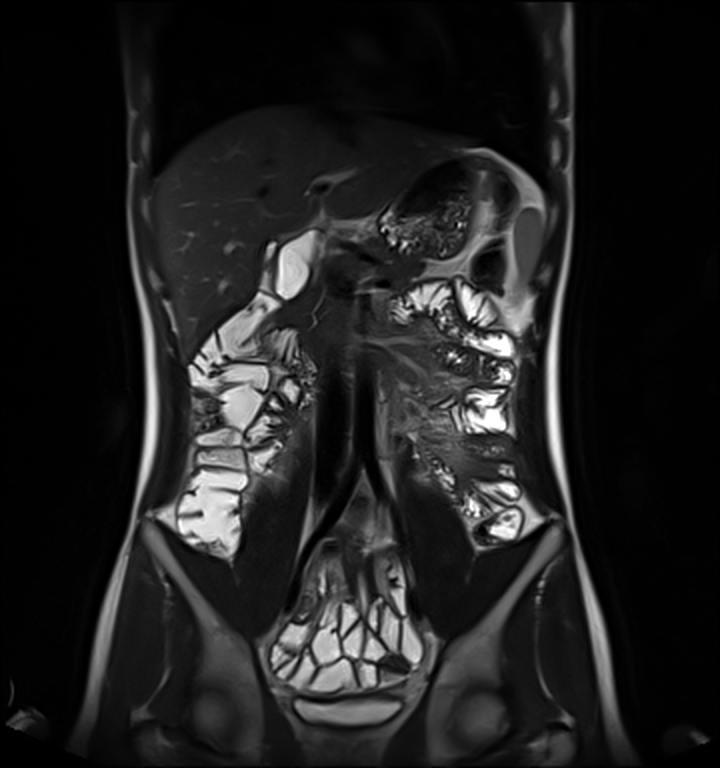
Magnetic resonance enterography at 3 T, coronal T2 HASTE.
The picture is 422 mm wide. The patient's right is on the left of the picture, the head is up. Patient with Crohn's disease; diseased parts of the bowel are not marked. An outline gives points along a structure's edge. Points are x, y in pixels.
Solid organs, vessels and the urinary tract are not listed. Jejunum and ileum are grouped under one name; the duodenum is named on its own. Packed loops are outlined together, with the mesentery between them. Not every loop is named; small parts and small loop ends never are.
Seen on this image: the stomach, the duodenum on both sides of the midline, the small intestine on both sides of the midline, the cecum on the patient's right, the ascending colon on the patient's right, the transverse colon on both sides of the midline, the descending colon on the patient's left and the sigmoid colon.
{"stomach": "outline (456, 154) (475, 156) (473, 163) (479, 168) (467, 190) (475, 209) (465, 249) (451, 259) (422, 259) (394, 251) (378, 231) (376, 220) (380, 212) (401, 198) (426, 168)", "duodenum": "outline (272, 318) (299, 330) (303, 355) (319, 362) (315, 379) (309, 373) (303, 379) (292, 375) (258, 355) (256, 336); outline (306, 228) (323, 230) (325, 239) (321, 257) (315, 262) (311, 281) (303, 293) (293, 301) (278, 305) (270, 289) (274, 252) (284, 240); outline (406, 288) (401, 294) (401, 303) (415, 314) (415, 319) (405, 329) (394, 329) (382, 319) (382, 306) (392, 294)", "small intestine": "outline (280, 376) (293, 378) (304, 390) (313, 392) (315, 399) (307, 409) (293, 416) (291, 435) (285, 442) (285, 449) (277, 456) (273, 471) (269, 475) (256, 475) (248, 469) (244, 432) (260, 413) (268, 390) (276, 385); outline (390, 558) (399, 558) (407, 570) (407, 615) (425, 642) (419, 667) (393, 687) (361, 693) (320, 695) (296, 691) (276, 679) (268, 665) (268, 648) (296, 613) (302, 598) (316, 595) (318, 572) (327, 572) (334, 600) (345, 600) (356, 590) (363, 594) (372, 586) (385, 594); outline (454, 276) (465, 278) (472, 288) (485, 294) (486, 308) (490, 302) (495, 304) (501, 316) (497, 327) (511, 332) (517, 342) (517, 367) (507, 394) (507, 417) (513, 440) (511, 459) (517, 468) (521, 495) (517, 501) (481, 519) (466, 517) (426, 465) (430, 456) (437, 456) (456, 470) (464, 467) (462, 436) (434, 406) (452, 394) (461, 394) (470, 380) (438, 367) (437, 363) (424, 373) (413, 359) (394, 349) (398, 342) (405, 342) (432, 351) (440, 334) (429, 319) (420, 317) (414, 321) (416, 314) (402, 303) (402, 294) (418, 280)", "cecum": "outline (178, 518) (237, 518) (241, 520) (241, 541) (229, 557) (192, 547) (176, 529)", "ascending colon": "outline (258, 290) (271, 294) (279, 307) (263, 320) (255, 336) (255, 351) (228, 357) (217, 366) (217, 389) (213, 392) (213, 413) (222, 424) (241, 432) (247, 454) (249, 485) (243, 492) (241, 519) (176, 519) (174, 508) (190, 473) (194, 453) (186, 364) (200, 342)", "transverse colon": "outline (256, 350) (271, 370) (271, 385) (253, 421) (245, 431) (238, 431) (222, 423) (214, 413) (216, 370) (228, 358) (241, 358); outline (480, 172) (489, 174) (491, 191) (483, 201) (470, 201) (468, 190) (476, 174)", "descending colon": "outline (494, 236) (503, 238) (507, 244) (507, 277) (501, 284) (503, 295) (478, 287) (470, 279) (472, 258); outline (492, 160) (509, 172) (519, 194) (501, 231) (492, 229) (492, 178) (486, 171)", "sigmoid colon": "outline (356, 494) (367, 500) (365, 515) (353, 526) (347, 543) (333, 557) (320, 561) (316, 550) (326, 540) (336, 539) (336, 528) (344, 525) (344, 510); outline (512, 506) (519, 506) (525, 516) (517, 539) (493, 547) (478, 545) (472, 537) (472, 528)"}